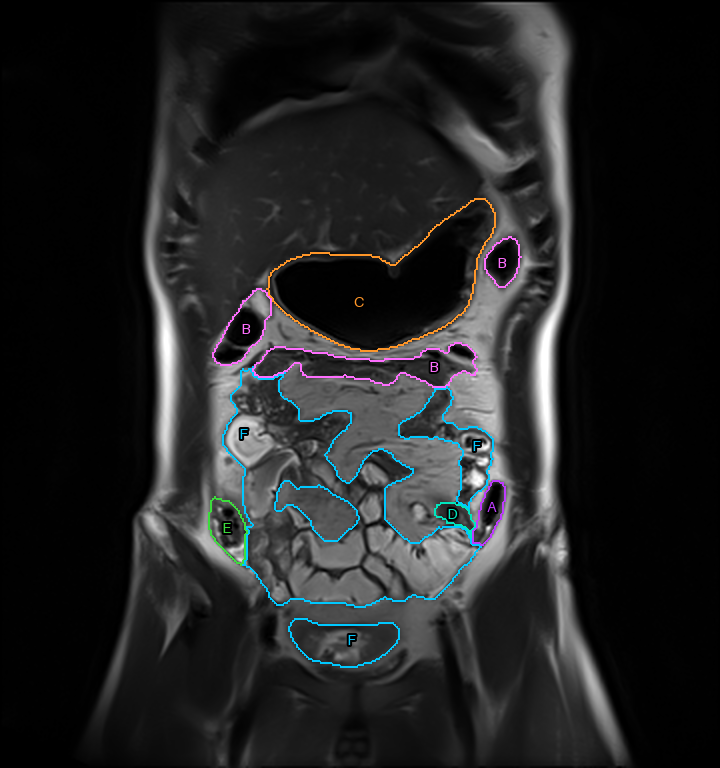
MR enterography, coronal T2-weighted HASTE, with lettered outlines.
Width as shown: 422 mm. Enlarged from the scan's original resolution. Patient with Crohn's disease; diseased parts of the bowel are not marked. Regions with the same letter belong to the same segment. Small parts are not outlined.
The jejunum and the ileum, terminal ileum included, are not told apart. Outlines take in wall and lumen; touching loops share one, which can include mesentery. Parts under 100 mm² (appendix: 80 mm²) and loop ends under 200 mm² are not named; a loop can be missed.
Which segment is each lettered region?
A: descending colon
B: transverse colon
C: stomach
D: sigmoid colon
E: cecum
F: jejunum/ileum